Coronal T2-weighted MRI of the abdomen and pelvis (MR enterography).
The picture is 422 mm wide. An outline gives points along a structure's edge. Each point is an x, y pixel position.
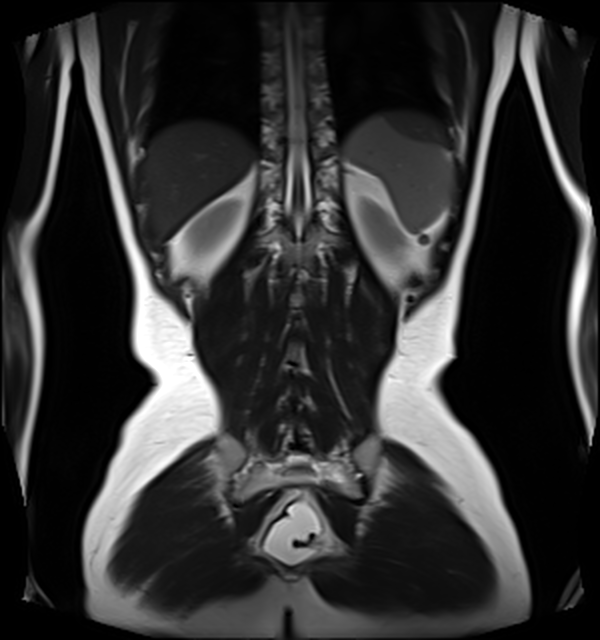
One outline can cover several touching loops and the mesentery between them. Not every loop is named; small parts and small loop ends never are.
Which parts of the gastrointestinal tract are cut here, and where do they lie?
The slice passes through the rectum.
The rectum is seen at outline (300, 496) (307, 498) (319, 512) (323, 531) (313, 542) (313, 557) (295, 567) (286, 567) (260, 549) (260, 538) (282, 508).